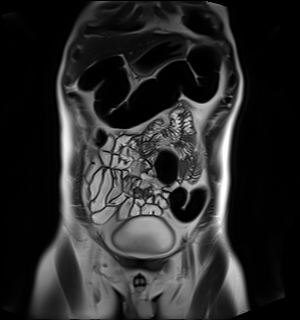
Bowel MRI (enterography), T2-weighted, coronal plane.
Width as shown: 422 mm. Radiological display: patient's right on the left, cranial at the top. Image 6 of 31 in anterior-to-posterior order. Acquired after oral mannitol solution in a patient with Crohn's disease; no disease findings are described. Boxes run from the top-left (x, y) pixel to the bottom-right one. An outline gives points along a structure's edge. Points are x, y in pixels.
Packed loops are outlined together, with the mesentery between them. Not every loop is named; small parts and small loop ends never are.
Seen on this image: the stomach, the jejunum/ileum on both sides of the midline, the ascending colon on the patient's right, the transverse colon on both sides of the midline and the sigmoid colon.
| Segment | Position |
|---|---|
| stomach | outline 173,38 180,38 186,43 187,48 183,58 176,58 168,61 150,76 139,77 133,72 128,61 132,60 164,40 |
| jejunum/ileum | outline 183,101 186,102 190,107 192,122 197,133 197,144 194,150 198,152 199,155 200,153 201,154 201,169 198,180 194,184 189,184 187,182 187,179 182,179 181,184 176,186 169,195 168,207 159,216 138,215 132,217 128,221 120,221 115,218 115,212 112,217 104,224 94,224 90,218 90,214 92,212 89,207 89,188 85,179 82,178 82,175 84,169 85,145 87,140 92,137 96,127 104,129 105,132 110,134 113,138 116,137 119,130 127,134 140,134 147,124 159,118 164,119 163,126 167,127 171,123 170,112, not counting the area inside outline 158,148 166,151 173,151 179,158 177,176 175,178 177,179 171,183 166,183 160,180 153,171 155,156 159,151, outline 133,160 138,160 138,164 140,166 139,173 137,175 130,172 132,170 130,166 132,164 and outline 147,179 154,179 160,182 162,185 160,187 151,187 150,186 143,187 141,186 140,183 |
| ascending colon | outline 113,56 121,56 123,60 122,66 99,84 92,92 85,90 82,91 77,84 77,80 82,73 103,58 |
| transverse colon | outline 196,45 198,47 210,46 215,49 220,56 219,65 221,67 218,90 209,102 197,103 183,94 175,105 162,111 139,126 132,128 112,128 101,123 93,109 92,103 94,93 106,79 117,72 124,63 132,92 141,81 155,75 158,70 170,61 185,60 189,50 |
| sigmoid colon | outline 161,149 173,152 178,158 177,176 171,183 166,183 160,180 154,167 155,156; box (169, 186) to (206, 222) |